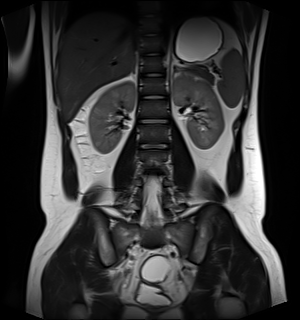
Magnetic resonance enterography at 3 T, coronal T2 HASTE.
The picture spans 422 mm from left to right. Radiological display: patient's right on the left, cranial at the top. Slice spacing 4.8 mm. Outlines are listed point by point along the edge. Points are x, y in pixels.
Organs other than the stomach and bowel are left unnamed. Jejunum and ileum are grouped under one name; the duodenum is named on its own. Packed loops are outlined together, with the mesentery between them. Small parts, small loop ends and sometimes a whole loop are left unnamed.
The stomach lies at outline (198, 14) (210, 17) (221, 26) (224, 37) (223, 45) (215, 55) (206, 60) (200, 62) (180, 62) (173, 55) (173, 41) (176, 32) (181, 24) (197, 16).
The ascending colon lies at outline (79, 107) (81, 107) (88, 115) (89, 128) (87, 136) (87, 145) (90, 161) (89, 167) (83, 165) (82, 155) (75, 143) (72, 133) (67, 126) (67, 121) (71, 118).
The rectum lies at outline (151, 254) (167, 255) (171, 263) (171, 271) (168, 275) (167, 280) (160, 284) (166, 294) (170, 297) (172, 303) (163, 309) (156, 309) (150, 306) (141, 305) (134, 299) (134, 292) (140, 279) (139, 267) (144, 259).